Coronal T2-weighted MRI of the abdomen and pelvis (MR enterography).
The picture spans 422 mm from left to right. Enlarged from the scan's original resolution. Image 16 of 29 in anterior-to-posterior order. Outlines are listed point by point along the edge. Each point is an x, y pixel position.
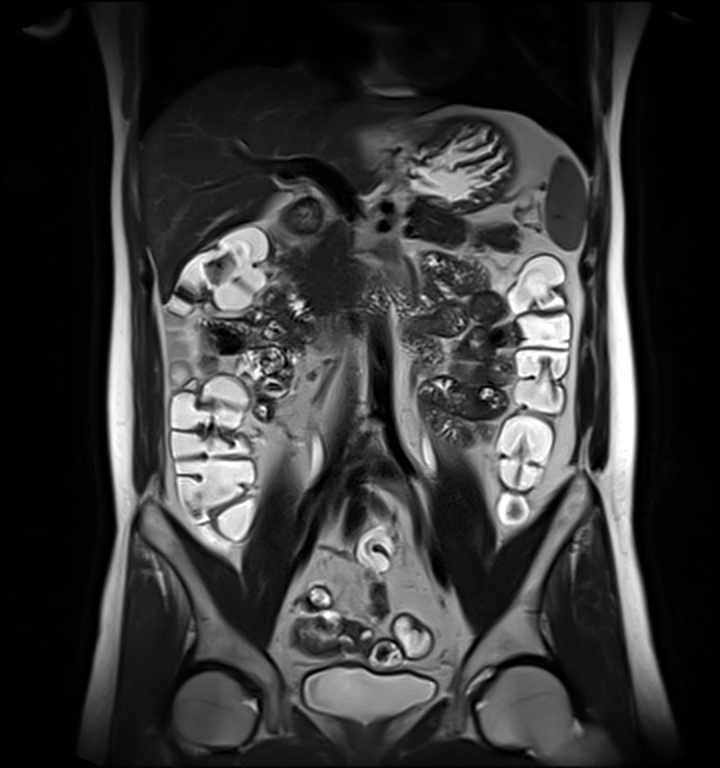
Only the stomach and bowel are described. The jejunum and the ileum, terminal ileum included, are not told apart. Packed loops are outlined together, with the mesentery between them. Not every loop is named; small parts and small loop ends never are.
This slice shows the stomach on both sides, the duodenum on both sides, the jejunum/ileum on both sides, the cecum on the right side, the ascending colon on the right side, the transverse colon on the right side, the descending colon on the left side and the sigmoid colon.
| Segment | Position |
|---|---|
| stomach | outline 300,198 303,198 299,204 303,216 301,227 309,235 296,235 280,221 280,212; outline 466,114 489,118 513,138 517,177 503,201 475,213 456,213 412,195 404,183 404,174 410,154 442,120 |
| duodenum | outline 304,196 315,196 323,208 323,223 311,235 302,227 304,216 300,204; outline 308,312 341,314 345,318 345,329 318,343 314,328 306,319; outline 398,266 409,272 415,284 413,309 405,315 360,315 356,304 372,280; outline 422,250 437,250 447,256 447,261 441,267 420,275 414,260 |
| jejunum/ileum | outline 274,282 305,302 305,311 297,319 307,328 309,343 293,370 287,395 277,402 273,419 264,423 250,411 252,388 247,381 229,373 204,375 200,367 204,353 200,320 204,316 235,316 236,312 243,312 266,284, not counting the area inside outline 220,358 233,358 233,363 231,364 231,369 229,371 222,371 221,369 218,369 218,362 220,361; outline 376,580 385,584 389,613 371,627 376,638 387,638 397,648 401,656 397,667 372,671 361,665 308,657 290,647 288,636 296,617 294,600 308,588 325,586 333,596 336,610 350,620 367,624 370,588; outline 372,526 385,526 395,538 391,565 381,575 374,575 354,557 360,536; outline 442,252 479,258 491,274 493,289 505,298 515,330 511,403 495,422 493,439 469,447 438,439 418,411 418,382 428,374 448,369 454,342 446,339 443,361 426,367 402,341 402,322 418,309 420,284 448,261 |
| cecum | outline 248,494 253,494 257,502 257,519 249,537 229,553 208,547 198,537 188,508 225,508 |
| ascending colon | outline 216,240 233,264 233,279 251,290 249,305 243,311 218,311 206,301 198,303 177,325 170,323 166,300 176,287 180,270 192,256; outline 174,362 187,364 198,380 208,374 229,374 251,388 251,409 239,429 251,442 257,479 241,499 225,507 186,509 176,497 168,451 168,400 174,389 170,366 |
| transverse colon | outline 236,224 259,226 271,236 271,257 265,266 267,283 257,293 234,279 234,264 228,252 218,245 220,234 |
| descending colon | outline 538,252 555,254 567,270 563,287 573,320 569,369 563,378 567,399 563,413 553,422 555,445 549,461 541,479 527,494 527,519 517,525 502,525 494,509 502,489 494,442 500,424 516,409 512,392 518,379 514,367 514,314 508,307 506,290 522,262 |
| sigmoid colon | outline 402,612 409,612 427,624 435,636 431,653 419,661 404,659 392,641 390,620 |